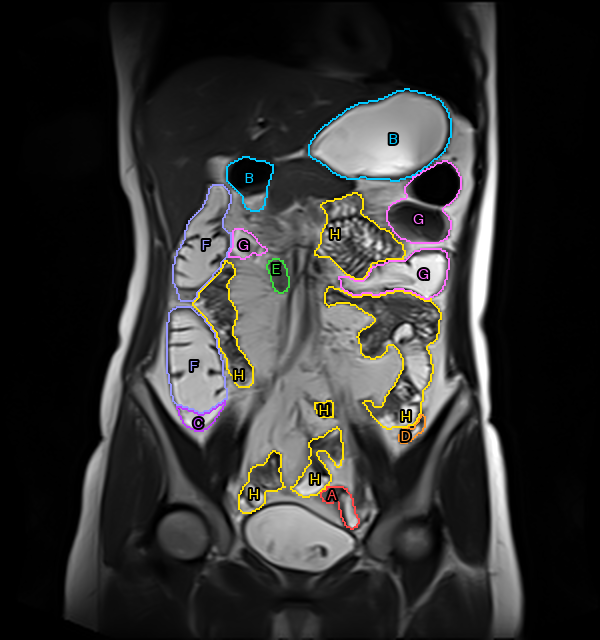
MR enterography, coronal T2-weighted HASTE, with lettered outlines.
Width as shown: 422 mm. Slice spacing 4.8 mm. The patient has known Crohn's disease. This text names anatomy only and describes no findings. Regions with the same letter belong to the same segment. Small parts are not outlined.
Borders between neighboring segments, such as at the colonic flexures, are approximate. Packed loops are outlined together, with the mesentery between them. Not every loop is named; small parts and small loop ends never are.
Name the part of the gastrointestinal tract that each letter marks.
A: sigmoid colon
B: stomach
C: cecum
D: descending colon
E: duodenum
F: ascending colon
G: transverse colon
H: small intestine